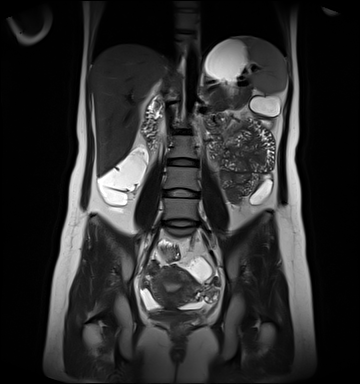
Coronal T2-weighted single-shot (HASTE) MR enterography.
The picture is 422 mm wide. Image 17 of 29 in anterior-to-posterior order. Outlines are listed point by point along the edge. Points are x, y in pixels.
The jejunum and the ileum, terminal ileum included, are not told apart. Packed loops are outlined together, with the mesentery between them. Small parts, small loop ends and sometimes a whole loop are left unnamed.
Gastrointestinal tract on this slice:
- Stomach: outline 231,37 238,38 246,44 249,63 245,65 235,83 237,91 229,95 223,86 216,84 205,76 202,64 206,53 215,44
- Duodenum: outline 156,93 159,93 163,100 162,117 157,123 161,144 158,150 152,154 147,148 146,141 141,134 140,129 145,106
- Jejunum/ileum: outline 157,251 160,252 163,256 168,258 168,264 165,265 157,261 154,256 155,252; outline 221,111 227,111 229,116 234,120 241,116 257,119 263,127 271,132 274,138 275,154 273,167 271,170 260,175 259,181 249,198 241,205 233,206 227,199 219,177 219,166 216,161 210,157 204,139 206,117 211,112
- Ascending colon: outline 139,145 144,146 149,155 145,177 137,188 128,194 128,200 122,210 120,212 115,211 101,197 96,179 122,160 132,148
- Descending colon: outline 257,94 276,96 281,101 280,113 273,118 273,126 270,129 263,126 249,109 250,99; outline 267,172 270,172 273,177 272,190 261,204 251,205 248,200 258,185 261,175
- Sigmoid colon: outline 167,238 172,239 179,247 180,257 176,261 170,262 169,258 163,255 158,249 157,243 161,239; outline 198,256 203,257 213,270 212,275 201,284 198,283 185,269 186,263 191,258
- Rectum: outline 195,315 197,315 201,319 199,324 182,327 177,332 173,330 173,327 182,318